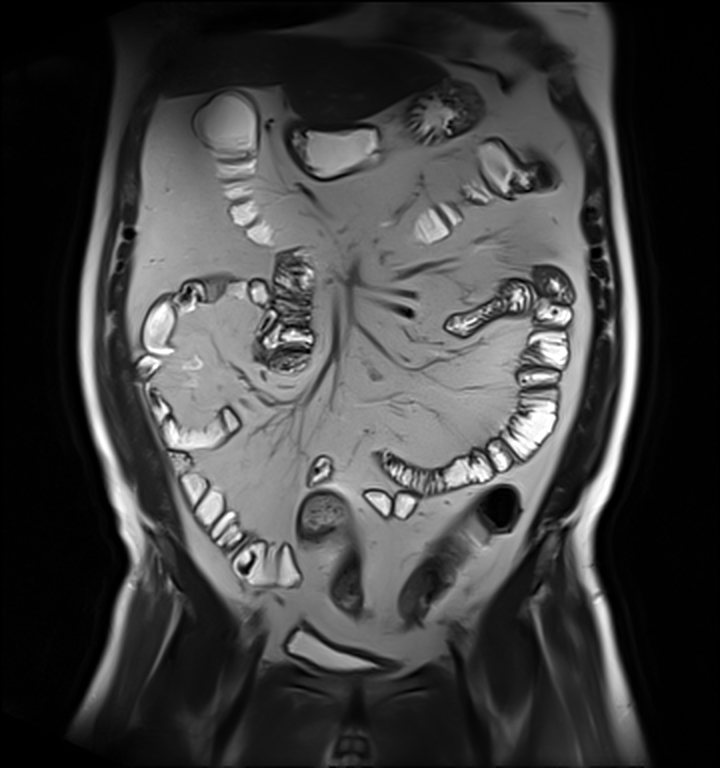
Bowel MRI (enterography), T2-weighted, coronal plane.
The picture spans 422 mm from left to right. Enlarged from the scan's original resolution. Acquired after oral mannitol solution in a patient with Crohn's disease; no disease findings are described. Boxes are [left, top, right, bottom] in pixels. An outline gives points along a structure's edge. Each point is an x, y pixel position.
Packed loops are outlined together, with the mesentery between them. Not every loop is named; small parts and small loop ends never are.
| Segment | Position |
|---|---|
| stomach | box [282, 118, 383, 181]; box [404, 78, 485, 145] |
| small intestine | outline 284,246 303,248 313,258 315,268 313,331 317,339 311,342 311,361 303,371 282,375 254,357 260,307 257,303 210,301 186,313 171,330 171,355 157,379 146,381 136,373 138,322 162,292 187,284 192,276 218,272 234,278 271,280 272,258; outline 150,388 157,390 160,400 171,404 171,411 180,424 194,430 209,426 224,404 239,412 243,427 229,443 219,449 196,447 189,457 225,494 227,505 252,536 267,540 272,550 284,540 291,542 303,570 301,589 282,589 277,585 266,589 261,585 250,587 242,583 239,577 232,575 230,560 212,545 207,535 200,533 170,473 170,464 152,433; box [304, 452, 335, 487]; outline 532,264 559,266 577,294 573,321 567,328 569,369 557,384 561,417 555,431 547,438 545,447 521,467 514,465 485,483 422,495 407,521 382,519 360,494 366,488 381,488 391,496 400,488 390,483 368,457 372,450 385,448 412,466 435,470 454,456 483,446 490,436 497,436 520,405 514,372 532,331 530,314 498,317 465,339 446,333 440,324 452,312 467,312 487,302 498,293 496,284 502,278 517,276 525,280 |
| transverse colon | outline 222,90 247,90 261,106 259,171 251,182 251,191 267,219 279,230 275,243 269,247 246,239 230,219 226,194 212,167 212,154 198,143 190,127 192,112 214,92; box [410, 200, 463, 243]; box [458, 134, 561, 207] |
| sigmoid colon | outline 318,490 335,492 353,508 351,521 357,549 361,552 359,581 363,609 371,612 369,619 344,615 330,601 332,574 340,554 346,549 344,538 334,539 330,535 321,543 298,539 294,520 300,504 306,496; outline 494,484 513,484 521,492 521,515 525,521 522,519 511,533 492,535 489,543 478,547 465,562 457,583 435,609 426,613 417,627 406,627 398,611 398,590 404,580 418,565 422,552 462,515 478,494 |